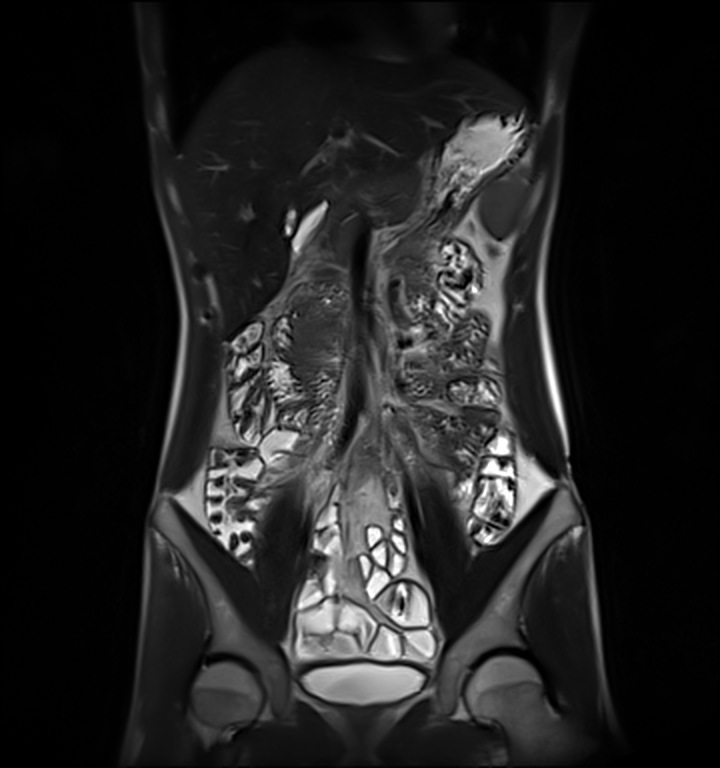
Magnetic resonance enterography at 3 T, coronal T2 HASTE.
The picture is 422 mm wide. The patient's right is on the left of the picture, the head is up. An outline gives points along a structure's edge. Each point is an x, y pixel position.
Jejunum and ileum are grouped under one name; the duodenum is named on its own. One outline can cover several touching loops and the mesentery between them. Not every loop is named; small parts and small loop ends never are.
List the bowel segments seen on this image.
This slice shows the stomach, the duodenum, the small intestine (jejunum and ileum) on both sides of the midline, the cecum to the right of the midline, the ascending colon to the right of the midline, the transverse colon on both sides of the midline, the descending colon to the left of the midline and the sigmoid colon.
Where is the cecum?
Outline (230, 494) (239, 500) (237, 505) (255, 520) (251, 549) (239, 557) (226, 551) (214, 539) (204, 515) (204, 512) (213, 512) (221, 506).
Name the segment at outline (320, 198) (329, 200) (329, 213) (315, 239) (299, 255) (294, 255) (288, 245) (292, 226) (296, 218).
Duodenum.
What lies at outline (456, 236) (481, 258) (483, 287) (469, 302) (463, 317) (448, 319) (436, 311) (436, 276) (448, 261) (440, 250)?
Transverse colon.